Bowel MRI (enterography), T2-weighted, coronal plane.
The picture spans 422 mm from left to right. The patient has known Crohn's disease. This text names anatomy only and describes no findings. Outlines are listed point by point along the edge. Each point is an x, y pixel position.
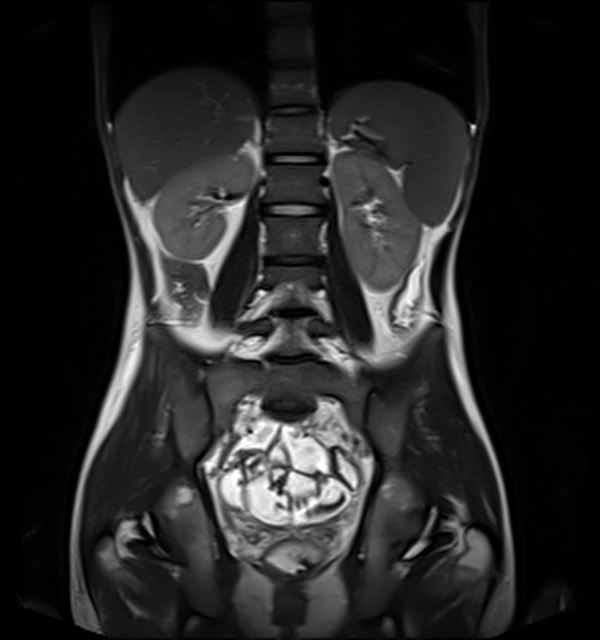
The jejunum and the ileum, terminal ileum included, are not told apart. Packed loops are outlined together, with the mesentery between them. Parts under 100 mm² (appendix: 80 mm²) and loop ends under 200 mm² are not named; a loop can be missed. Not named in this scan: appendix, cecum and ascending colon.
The small bowel lies in 2 separate regions: outline 166,256 171,256 178,264 197,266 205,272 207,295 201,302 197,321 193,325 188,325 182,319 178,304 168,293 168,282 162,267 162,260; outline 254,416 267,416 276,422 291,424 317,438 327,448 329,471 345,480 353,496 351,509 335,519 298,529 293,525 266,525 252,519 241,507 226,503 218,489 222,460 238,439 242,426.
The descending colon is seen at outline 418,260 423,260 423,295 417,319 407,333 398,335 388,325 388,304 406,272.
The sigmoid colon is seen at outline 330,446 343,448 357,468 359,487 353,495 346,480 330,471.
Rectum: outline 286,538 315,544 323,552 323,559 301,577 288,579 278,575 262,561 262,556 272,544.